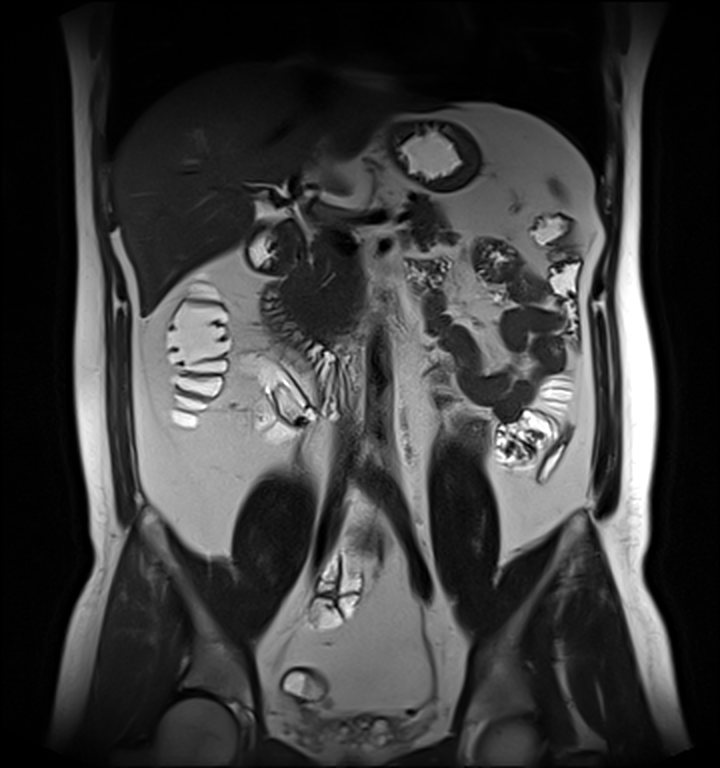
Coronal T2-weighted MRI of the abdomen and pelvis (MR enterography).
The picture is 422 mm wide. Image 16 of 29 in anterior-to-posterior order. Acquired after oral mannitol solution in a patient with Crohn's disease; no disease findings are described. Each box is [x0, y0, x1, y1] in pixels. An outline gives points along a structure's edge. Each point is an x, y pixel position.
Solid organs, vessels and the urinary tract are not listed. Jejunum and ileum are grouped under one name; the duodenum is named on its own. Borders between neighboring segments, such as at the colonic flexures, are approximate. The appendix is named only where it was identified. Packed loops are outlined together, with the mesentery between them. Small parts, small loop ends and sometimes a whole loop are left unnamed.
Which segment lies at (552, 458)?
Descending colon.
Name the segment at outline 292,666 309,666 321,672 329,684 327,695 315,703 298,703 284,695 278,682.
Sigmoid colon.
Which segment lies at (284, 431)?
Small intestine.
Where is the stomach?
Box [244, 222, 291, 275]; box [388, 118, 483, 191].
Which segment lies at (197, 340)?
Ascending colon.
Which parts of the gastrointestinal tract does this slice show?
This slice shows the stomach on both sides of the midline, the duodenum, the small intestine on both sides of the midline, the ascending colon on the patient's right, the descending colon on the patient's left and the sigmoid colon on the patient's right.